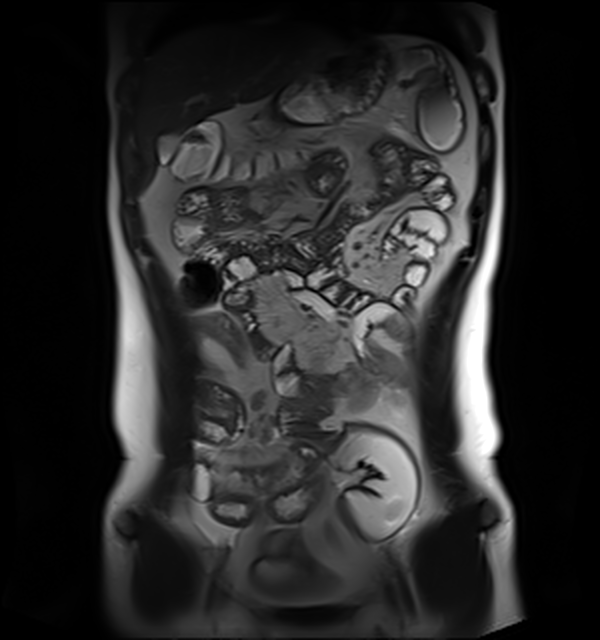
MR enterography, coronal T2-weighted HASTE.
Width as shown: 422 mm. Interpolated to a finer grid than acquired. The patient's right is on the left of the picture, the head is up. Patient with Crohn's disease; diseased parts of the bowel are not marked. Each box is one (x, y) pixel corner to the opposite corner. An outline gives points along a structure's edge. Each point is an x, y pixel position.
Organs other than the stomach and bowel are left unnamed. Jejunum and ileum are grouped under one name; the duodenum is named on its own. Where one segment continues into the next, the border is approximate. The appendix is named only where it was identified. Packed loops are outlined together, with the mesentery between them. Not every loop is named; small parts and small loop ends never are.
The slice passes through the stomach, the small intestine on both sides of the midline, the transverse colon on both sides of the midline, the descending colon on the patient's left and the sigmoid colon.
Gastrointestinal tract on this slice:
- Stomach: box (272, 40) to (395, 125)
- Small intestine: outline 388,134 399,138 406,166 412,158 435,158 445,175 451,176 455,190 455,203 447,212 453,224 451,239 447,245 437,248 431,260 431,275 421,286 419,295 399,315 378,323 371,330 363,359 356,359 348,349 347,323 326,323 306,313 275,275 260,273 251,282 251,309 257,316 259,327 272,340 291,340 291,359 303,372 303,381 295,397 278,395 270,387 270,364 262,363 254,355 248,340 222,311 222,296 232,278 215,263 174,251 168,239 168,226 176,217 172,202 186,186 211,186 213,205 203,214 211,237 234,254 256,258 266,254 275,256 296,236 317,238 320,232 330,229 330,224 344,208 349,210 352,204 367,204 382,191 374,162 368,155 368,146, minus the area inside outline 416,190 429,205 404,207 383,228 377,242 377,257 382,262 398,250 407,252 411,258 403,266 399,283 380,297 354,281 354,272 346,257 346,242 342,238 364,218 377,214 384,206; outline 198,382 213,382 233,392 245,410 241,435 231,443 219,444 221,455 211,472 214,494 255,494 263,504 259,519 243,529 226,529 212,521 204,513 204,504 196,503 186,491 188,468 194,459 190,440 198,437 194,419 196,402 192,393; outline 328,146 337,146 347,156 349,166 345,179 335,191 329,195 315,191 288,195 269,215 250,217 244,209 241,223 220,221 216,207 218,190 236,186 249,188 276,176 317,172 322,162 316,159 316,154 320,148; box (266, 482) to (323, 523); outline 306,442 319,448 323,456 321,461 306,461 298,453 298,448
- Transverse colon: outline 200,120 217,120 225,132 225,149 244,156 249,156 256,148 311,148 313,155 303,167 274,171 267,177 247,183 233,179 176,179 170,173 172,150 182,132; outline 428,44 437,48 439,61 413,87 400,89 398,80 402,71 402,52 410,46
- Descending colon: box (414, 58) to (467, 153)
- Sigmoid colon: box (260, 526) to (301, 557); outline 304,374 327,374 333,382 337,407 331,417 321,422 322,428 339,430 342,420 375,420 399,432 421,464 421,503 415,515 387,541 366,545 336,521 336,492 359,482 366,472 355,467 334,471 317,445 306,441 305,437 282,435 270,421 278,396 295,398